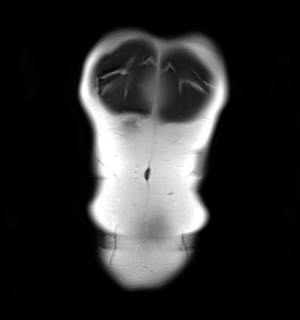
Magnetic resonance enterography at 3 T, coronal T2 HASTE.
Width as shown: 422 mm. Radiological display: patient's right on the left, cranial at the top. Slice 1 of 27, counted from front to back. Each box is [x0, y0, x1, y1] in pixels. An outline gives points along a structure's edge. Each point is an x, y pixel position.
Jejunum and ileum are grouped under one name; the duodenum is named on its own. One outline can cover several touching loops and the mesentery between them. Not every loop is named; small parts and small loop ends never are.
This image shows no part of the stomach, small intestine, colon or rectum.